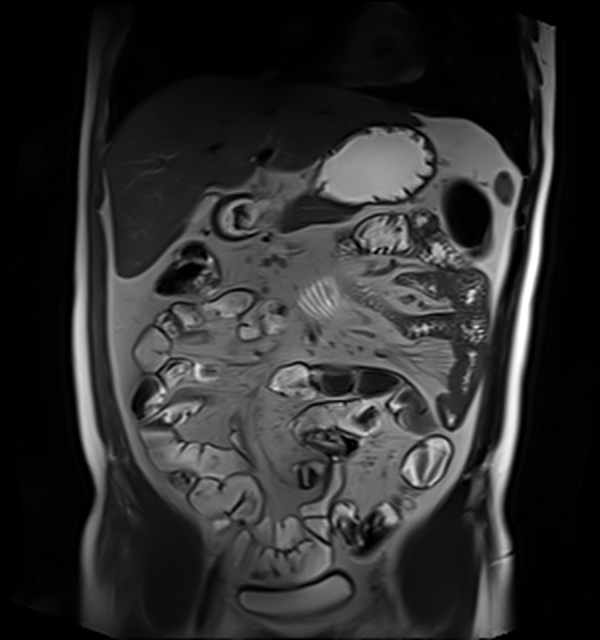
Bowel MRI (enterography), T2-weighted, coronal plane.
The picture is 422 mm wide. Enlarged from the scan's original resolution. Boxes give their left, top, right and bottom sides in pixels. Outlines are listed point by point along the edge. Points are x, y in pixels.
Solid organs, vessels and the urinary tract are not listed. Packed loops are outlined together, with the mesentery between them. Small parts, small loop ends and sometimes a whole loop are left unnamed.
Seen on this image: the stomach on both sides, the small intestine on both sides, the transverse colon on both sides, the descending colon on the left side and the sigmoid colon.
{"stomach": "box left=210, top=194, right=281, bottom=241; box left=312, top=124, right=437, bottom=207", "small intestine": "outline (232, 288) (249, 288) (262, 298) (281, 302) (287, 308) (281, 329) (255, 341) (242, 341) (236, 335) (238, 322) (235, 319) (212, 319) (197, 331) (180, 335) (171, 344) (171, 355) (211, 366) (217, 372) (217, 379) (198, 383) (186, 377) (169, 390) (167, 397) (193, 394) (205, 398) (205, 405) (175, 428) (177, 433) (184, 440) (209, 442) (220, 448) (229, 448) (232, 445) (230, 436) (235, 434) (235, 443) (247, 456) (251, 464) (249, 471) (263, 490) (263, 511) (268, 518) (279, 520) (295, 514) (300, 504) (319, 498) (326, 489) (330, 468) (334, 465) (321, 449) (304, 445) (292, 435) (292, 420) (308, 405) (306, 402) (349, 394) (371, 398) (379, 404) (381, 427) (366, 437) (351, 457) (341, 460) (345, 481) (327, 500) (327, 517) (333, 526) (333, 563) (323, 573) (305, 581) (278, 579) (258, 569) (258, 548) (267, 546) (269, 537) (258, 535) (249, 549) (242, 549) (236, 543) (241, 525) (232, 523) (223, 531) (214, 531) (210, 520) (194, 511) (186, 498) (170, 485) (166, 472) (150, 461) (138, 437) (138, 422) (130, 411) (132, 394) (142, 379) (142, 372) (132, 359) (132, 346) (140, 332) (172, 302) (183, 300) (199, 304) (212, 292) (219, 294); box left=296, top=278, right=333, bottom=315; outline (412, 210) (429, 210) (435, 214) (445, 239) (489, 278) (489, 327) (481, 377) (465, 419) (455, 431) (442, 427) (442, 416) (434, 407) (436, 396) (446, 391) (446, 372) (454, 361) (450, 344) (435, 337) (424, 337) (419, 341) (406, 339) (391, 321) (360, 301) (360, 296) (367, 292) (404, 314) (419, 316) (439, 312) (442, 305) (439, 301) (394, 281) (402, 272) (421, 272) (426, 266) (415, 257) (379, 253) (340, 255) (336, 251) (336, 236) (351, 230) (366, 216)", "transverse colon": "box left=154, top=240, right=221, bottom=295; outline (456, 178) (465, 178) (473, 184) (473, 197) (463, 221) (450, 231) (442, 215) (442, 194) (446, 182)", "descending colon": "outline (474, 186) (487, 196) (491, 206) (491, 245) (481, 257) (472, 257) (452, 237) (452, 230) (468, 215)", "sigmoid colon": "outline (286, 360) (305, 360) (308, 364) (367, 362) (390, 372) (401, 372) (425, 394) (433, 410) (435, 427) (419, 435) (410, 435) (405, 427) (398, 427) (388, 417) (379, 401) (360, 397) (357, 393) (337, 397) (312, 395) (305, 401) (282, 401) (270, 391) (268, 376); box left=290, top=458, right=331, bottom=489; outline (430, 434) (443, 434) (453, 442) (453, 457) (445, 475) (431, 489) (417, 496) (415, 509) (403, 518) (373, 559) (354, 559) (342, 545) (338, 534) (334, 533) (328, 517) (330, 500) (336, 494) (351, 498) (359, 513) (365, 516) (378, 502) (396, 493) (402, 483) (398, 475) (402, 456) (412, 444)"}